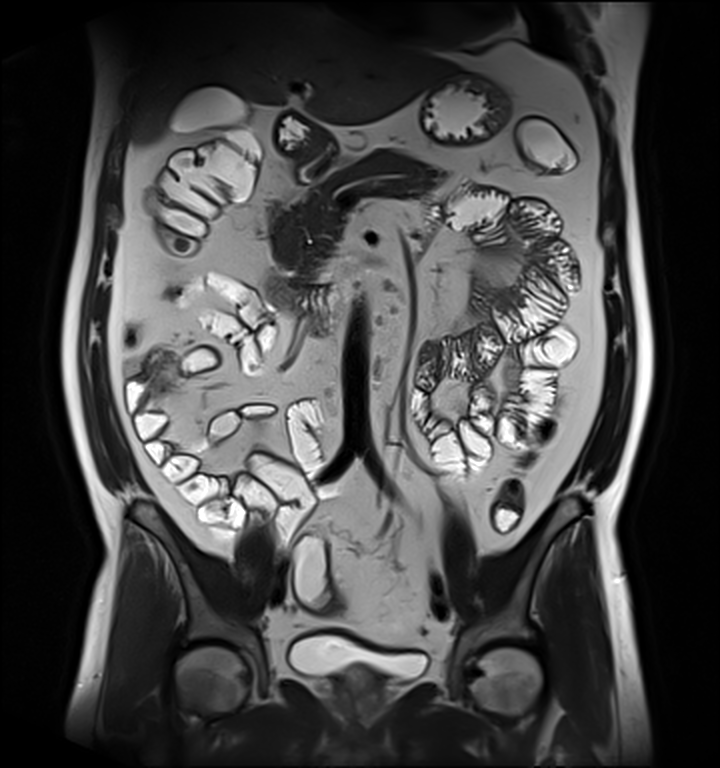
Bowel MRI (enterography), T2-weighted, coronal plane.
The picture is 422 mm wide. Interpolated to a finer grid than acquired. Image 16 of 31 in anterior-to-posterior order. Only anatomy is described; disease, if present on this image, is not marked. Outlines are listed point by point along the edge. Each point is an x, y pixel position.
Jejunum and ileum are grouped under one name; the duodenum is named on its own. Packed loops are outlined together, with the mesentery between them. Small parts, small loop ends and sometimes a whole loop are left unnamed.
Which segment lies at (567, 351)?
Small intestine (jejunum and ileum).
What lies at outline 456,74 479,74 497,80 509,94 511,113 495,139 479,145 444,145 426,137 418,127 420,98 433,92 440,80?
Stomach.
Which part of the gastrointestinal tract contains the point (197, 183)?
Ascending colon.
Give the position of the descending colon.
Outline 528,114 551,118 571,140 579,161 565,175 540,175 524,165 514,139 514,124; outline 542,414 551,414 561,424 561,433 541,453 532,453 526,446 532,441 530,432.
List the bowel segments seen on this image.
Seen on this image: the stomach on both sides of the midline, the duodenum on both sides of the midline, the small intestine (jejunum and ileum) on both sides of the midline, the cecum on the patient's right, the ascending colon on the patient's right, the transverse colon on the patient's right, the descending colon on the patient's left and the sigmoid colon on both sides of the midline.